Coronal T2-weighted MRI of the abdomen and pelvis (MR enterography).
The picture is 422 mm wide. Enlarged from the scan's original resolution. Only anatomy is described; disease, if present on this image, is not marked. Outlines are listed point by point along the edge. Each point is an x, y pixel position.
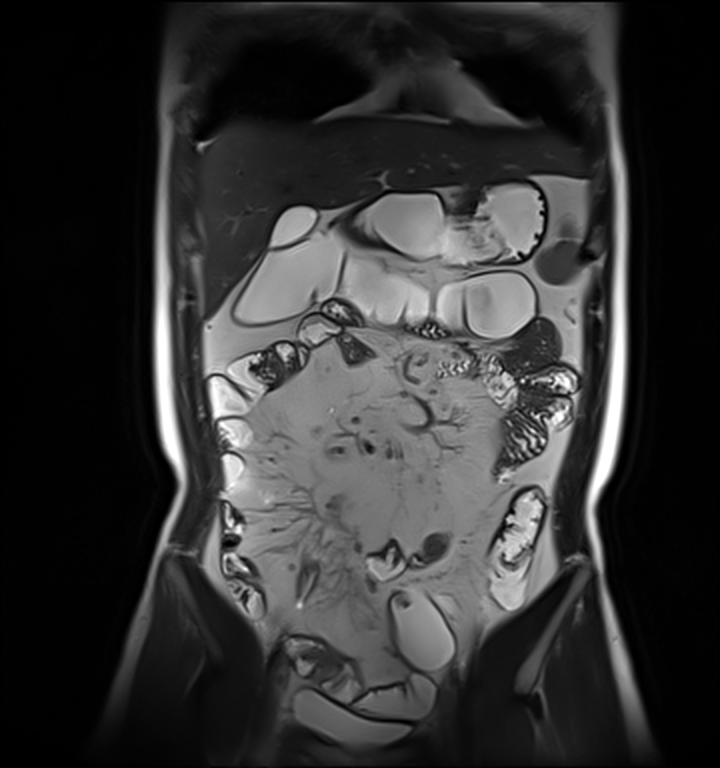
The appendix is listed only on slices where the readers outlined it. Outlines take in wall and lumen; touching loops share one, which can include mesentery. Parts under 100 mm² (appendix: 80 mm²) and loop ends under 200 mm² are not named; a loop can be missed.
The stomach lies at outline (516, 176) (533, 180) (545, 192) (549, 204) (545, 239) (525, 263) (456, 267) (435, 259) (412, 261) (381, 247) (360, 245) (342, 235) (340, 216) (367, 202) (376, 192) (435, 190) (447, 207) (455, 210) (466, 194) (492, 180).
The jejunum/ileum appears in 6 parts: outline (330, 298) (347, 302) (359, 314) (361, 325) (348, 327) (347, 331) (365, 342) (375, 352) (375, 357) (357, 367) (350, 367) (332, 339) (312, 349) (307, 365) (277, 389) (266, 393) (245, 416) (251, 428) (251, 439) (241, 450) (245, 473) (225, 495) (245, 516) (247, 523) (239, 553) (257, 566) (261, 576) (259, 583) (267, 598) (265, 617) (261, 621) (252, 621) (234, 599) (218, 567) (220, 524) (216, 500) (222, 487) (218, 463) (220, 450) (208, 415) (204, 380) (208, 374) (223, 372) (234, 358) (242, 354) (263, 350) (276, 340) (295, 340) (300, 320); outline (286, 634) (321, 636) (355, 660) (368, 688) (401, 682) (414, 672) (427, 674) (437, 682) (435, 703) (421, 717) (378, 719) (356, 715) (324, 699) (307, 679) (294, 673) (280, 645); outline (302, 558) (309, 558) (317, 562) (319, 577) (313, 591) (307, 596) (303, 605) (298, 607) (296, 605) (296, 578) (300, 571); outline (430, 532) (447, 532) (451, 536) (449, 551) (439, 561) (421, 569) (406, 569) (389, 581) (376, 581) (366, 573) (364, 556) (368, 552) (379, 550) (390, 538) (395, 538) (401, 549) (409, 554) (420, 547) (424, 536); outline (424, 322) (435, 322) (449, 337) (432, 341) (414, 335) (412, 330); outline (534, 316) (545, 316) (557, 326) (563, 340) (561, 359) (579, 374) (579, 389) (573, 394) (573, 417) (565, 427) (549, 432) (541, 455) (524, 463) (511, 479) (498, 483) (492, 466) (504, 443) (500, 431) (504, 410) (488, 397) (479, 379) (436, 377) (436, 364) (456, 342) (497, 352).
The ascending colon lies at outline (242, 286) (279, 318) (277, 325) (242, 327) (228, 319) (230, 298).
The transverse colon occupies outline (328, 230) (337, 234) (346, 250) (377, 256) (392, 270) (415, 274) (432, 290) (478, 270) (523, 272) (537, 290) (539, 313) (501, 345) (448, 335) (435, 321) (424, 321) (411, 331) (362, 325) (360, 314) (337, 295) (280, 323) (273, 311) (246, 291) (246, 280) (270, 250) (293, 244) (308, 232).
Descending colon: outline (526, 484) (541, 486) (545, 523) (527, 570) (529, 589) (525, 601) (519, 609) (502, 609) (486, 595) (486, 554) (506, 515) (506, 502).
Sigmoid colon: outline (404, 586) (415, 586) (424, 592) (451, 592) (459, 602) (457, 613) (447, 620) (457, 638) (457, 655) (437, 673) (412, 671) (394, 651) (386, 602) (394, 590).